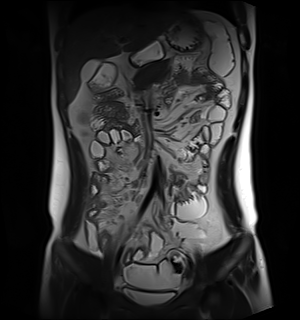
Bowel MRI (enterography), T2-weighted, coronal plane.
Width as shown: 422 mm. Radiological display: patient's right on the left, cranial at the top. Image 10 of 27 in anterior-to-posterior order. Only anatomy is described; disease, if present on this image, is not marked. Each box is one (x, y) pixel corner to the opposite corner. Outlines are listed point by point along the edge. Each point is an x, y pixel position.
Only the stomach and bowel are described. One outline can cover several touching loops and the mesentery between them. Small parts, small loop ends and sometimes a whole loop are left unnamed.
Stomach, 2 separate parts: box (127, 38) to (166, 69); box (165, 13) to (203, 52).
Duodenum: box (162, 81) to (173, 105).
The small intestine appears in 3 parts: outline 112,87 119,88 125,92 123,96 116,99 125,102 125,106 128,109 130,115 128,121 130,125 135,118 137,118 141,126 141,133 140,138 137,141 120,141 116,144 112,143 111,145 104,147 106,157 112,165 112,168 105,172 110,177 110,180 101,185 97,196 106,202 107,206 100,209 97,215 92,218 92,220 97,224 98,232 101,230 105,230 110,236 110,243 103,254 100,249 95,251 90,250 84,236 85,214 87,210 92,207 91,194 89,190 90,173 92,171 98,171 94,163 96,160 91,158 88,153 89,144 95,138 95,134 88,120 93,114 91,113 91,107 99,102 95,100 94,94; outline 154,228 158,233 162,235 165,241 165,247 157,258 154,261 140,260 134,261 129,265 124,265 121,262 121,257 128,247 132,246 134,250 136,246 139,245 142,248 144,248 148,239 148,232 150,229; outline 182,53 196,53 197,59 192,66 192,70 201,65 204,65 216,76 222,79 224,84 231,92 230,96 232,101 231,107 227,110 227,114 224,120 222,135 219,141 210,150 208,161 209,176 207,181 207,191 204,195 208,202 208,210 205,215 195,220 182,219 178,216 172,215 169,209 175,197 177,198 178,201 182,201 189,195 186,185 195,185 198,177 201,174 202,162 198,155 195,156 193,161 184,162 184,153 181,150 181,148 189,145 191,138 198,132 203,125 209,124 207,114 209,110 215,105 215,101 206,99 200,102 194,100 196,95 206,90 206,86 203,84 179,85 176,83 175,79 169,78 169,68 172,62 173,54.
The transverse colon lies in 2 separate regions: box (86, 61) to (118, 92); box (202, 19) to (229, 40).
The descending colon occupies box (207, 35) to (235, 77).
Sigmoid colon: outline 170,215 175,216 180,220 193,221 208,233 207,239 202,241 196,249 195,258 192,260 192,273 188,278 182,280 181,284 176,290 173,290 168,294 147,292 129,286 124,279 121,268 129,266 134,262 158,263 164,257 165,251 171,247 179,247 181,242 180,239 174,236 170,231 172,226.